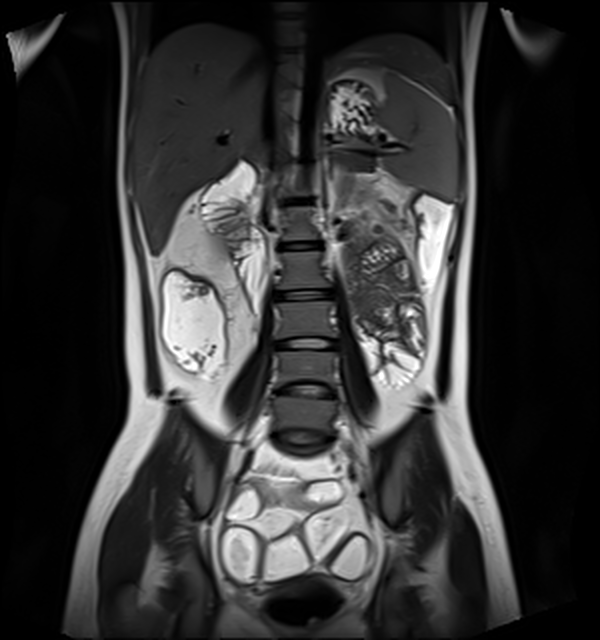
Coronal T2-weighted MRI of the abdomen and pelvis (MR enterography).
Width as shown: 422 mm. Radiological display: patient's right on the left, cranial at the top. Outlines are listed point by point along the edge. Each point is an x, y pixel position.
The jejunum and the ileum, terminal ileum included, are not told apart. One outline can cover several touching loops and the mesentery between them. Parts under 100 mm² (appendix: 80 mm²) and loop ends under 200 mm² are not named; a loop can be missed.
The stomach is seen at outline 346,78 365,82 375,92 377,121 383,131 369,141 326,133 322,129 328,90 334,82.
The duodenum is seen at outline 238,158 249,160 259,170 259,187 245,208 249,221 261,230 267,246 265,289 257,313 252,313 246,303 226,242 206,229 198,211 200,194 225,174.
The small intestine lies in 2 separate regions: outline 260,452 277,452 290,458 333,456 341,468 339,481 343,486 343,497 337,503 349,506 351,523 343,530 333,549 321,561 314,561 307,571 279,581 262,579 257,583 234,583 226,577 218,559 218,536 222,528 232,525 224,517 230,500 240,491 242,484 247,484 252,478 265,478 276,486 288,488 302,483 256,473 254,464, not counting the area inside outline 264,506 283,506 283,507 272,509 271,511 268,511 267,513 260,515 262,513 262,510 264,509 and outline 286,508 291,508 292,510 313,510 314,508 321,508 321,509 314,511 311,515 306,515 301,520 301,523 298,525 298,516 293,511 290,511 289,509; outline 354,214 363,214 370,222 381,224 401,242 411,262 425,308 427,347 417,356 421,371 401,389 386,389 372,381 358,345 350,288 342,259 342,248 348,237 346,218.
The ascending colon lies at outline 174,266 194,276 207,278 225,304 229,351 225,365 211,381 204,381 178,367 160,341 158,282 162,274.
Descending colon: outline 422,190 455,206 441,271 429,289 422,283 416,263 416,220 408,207 408,200.
The sigmoid colon lies at outline 346,532 363,532 373,544 371,573 357,581 342,581 324,565.
The rectum occupies outline 310,582 323,582 341,594 343,603 335,613 325,619 290,621 284,619 275,609 266,607 268,600 297,594.